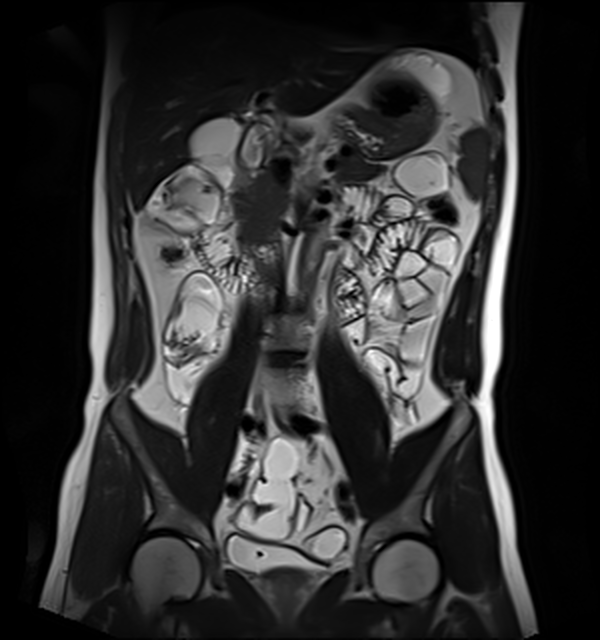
Coronal T2-weighted MRI of the abdomen and pelvis (MR enterography).
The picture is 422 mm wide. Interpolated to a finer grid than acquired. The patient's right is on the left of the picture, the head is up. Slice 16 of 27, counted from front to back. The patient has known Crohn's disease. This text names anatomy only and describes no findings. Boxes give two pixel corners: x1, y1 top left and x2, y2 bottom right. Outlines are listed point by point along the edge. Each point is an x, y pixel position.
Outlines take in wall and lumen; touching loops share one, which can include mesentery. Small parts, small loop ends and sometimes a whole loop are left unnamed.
Seen on this image: the stomach on the patient's left, the duodenum, the jejunum/ileum on both sides of the midline, the cecum on the patient's right, the ascending colon on the patient's right, the transverse colon on the patient's left, the descending colon on the patient's left and the sigmoid colon on both sides of the midline.
The stomach is seen at box x1=330 y1=72 x2=441 y2=159.
Duodenum, 2 separate parts: box x1=236 y1=124 x2=265 y2=173; box x1=244 y1=242 x2=281 y2=265.
The jejunum/ileum appears in 3 parts: outline 204,228 227,236 238,264 242,254 251,256 257,264 261,281 243,293 232,293 214,281 192,253 192,244 189,241 184,243 186,238 195,236; outline 240,424 244,430 261,436 261,455 249,493 246,484 239,479 228,483 230,462 240,443; outline 350,184 405,194 436,226 451,230 461,242 461,251 451,272 447,303 429,340 423,379 419,391 409,399 394,395 388,389 386,376 362,361 362,350 370,346 381,346 392,356 397,356 402,324 382,317 370,301 367,308 369,337 365,345 352,347 342,331 342,322 334,305 336,266 362,223 346,219 340,207 340,194, not counting the area inside outline 360,272 367,272 370,276 379,278 369,295 366,293 366,288 362,283.
The cecum occupies outline 162,340 172,348 185,346 198,356 211,356 209,365 189,384 187,405 180,405 168,393 160,353.
The ascending colon lies in 3 separate regions: box x1=144 y1=164 x2=233 y2=237; box x1=160 y1=246 x2=183 y2=265; box x1=162 y1=270 x2=223 y2=355.
Transverse colon: outline 408,54 429,54 449,70 451,91 445,99 436,101 415,77 406,73 402,60.
The descending colon lies in 2 separate regions: outline 382,390 389,390 400,400 417,402 421,419 410,425 394,417 386,407; outline 426,150 441,152 451,166 449,195 459,212 455,227 432,221 420,204 392,181 392,168 396,162 404,156.
The sigmoid colon appears in 2 parts: outline 278,436 289,438 299,450 297,485 311,506 313,517 295,535 283,541 264,543 238,531 232,525 232,514 250,497 260,473 264,450; box x1=302 y1=524 x2=349 y2=563.